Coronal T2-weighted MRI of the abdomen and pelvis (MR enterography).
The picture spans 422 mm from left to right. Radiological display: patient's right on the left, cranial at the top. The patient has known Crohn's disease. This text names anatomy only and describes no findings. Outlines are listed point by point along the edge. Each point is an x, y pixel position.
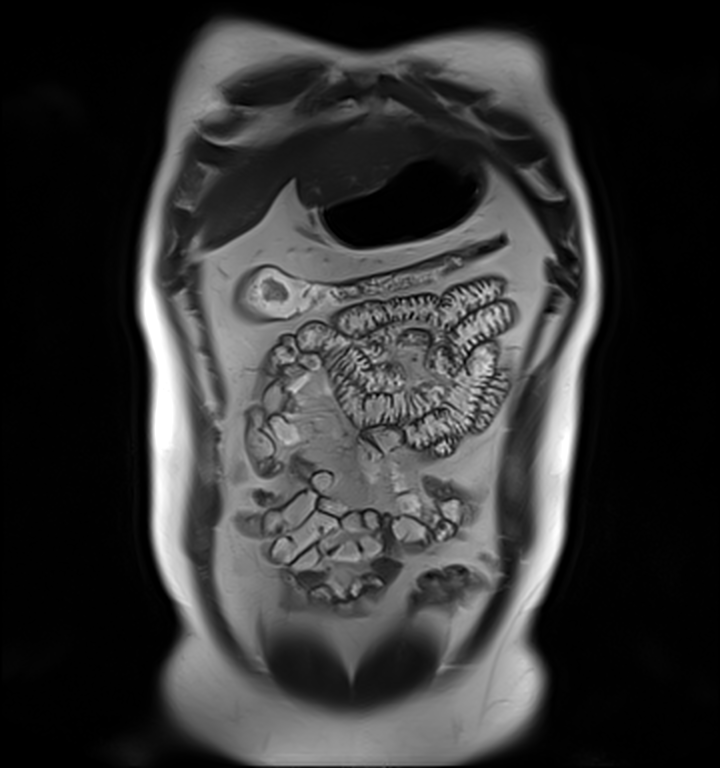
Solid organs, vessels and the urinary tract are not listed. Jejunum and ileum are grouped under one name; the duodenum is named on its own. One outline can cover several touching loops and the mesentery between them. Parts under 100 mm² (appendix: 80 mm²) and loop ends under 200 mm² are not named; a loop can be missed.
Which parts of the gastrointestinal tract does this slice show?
This slice shows the stomach, the small intestine on both sides of the midline, the transverse colon on both sides of the midline and the sigmoid colon to the left of the midline.
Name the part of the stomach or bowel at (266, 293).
Transverse colon.
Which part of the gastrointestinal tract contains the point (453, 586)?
Sigmoid colon.
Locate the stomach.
Outline 446,146 473,148 487,176 487,189 461,223 425,239 373,249 348,249 326,233 320,223 324,206 348,194 371,190 404,164.
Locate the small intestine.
Outline 392,452 401,464 407,491 421,500 421,515 416,522 427,524 432,519 434,500 422,487 422,478 435,476 442,482 453,478 467,492 475,512 473,523 469,527 460,525 453,537 438,539 423,553 406,555 402,551 399,561 403,569 379,601 368,599 365,593 359,598 357,605 367,614 365,617 336,617 331,611 294,613 280,607 278,602 286,587 280,570 288,566 266,561 260,546 286,536 274,533 250,539 232,521 238,512 263,514 272,509 252,501 252,488 259,486 264,492 279,494 281,501 272,508 291,500 298,490 309,488 290,473 290,456 297,454 302,460 313,462 316,470 333,474 333,487 318,496 339,500 348,512 375,508 384,514 401,516 396,498 392,497 394,482 388,465, excluding the area inside outline 320,528 324,536 337,532 342,528 350,532 363,530 364,528 373,530 371,535 362,537 357,545 353,539 348,539 336,545 333,549 328,549 325,555 334,564 359,562 366,558 375,558 371,562 371,567 377,572 377,575 375,573 364,573 363,575 360,573 359,577 349,584 346,591 332,573 332,570 322,565; outline 492,272 505,276 505,291 497,299 513,300 521,319 513,329 493,338 499,342 499,363 493,369 509,372 509,393 483,435 470,431 459,442 459,451 443,459 428,459 427,449 414,449 406,441 385,454 377,481 370,483 358,457 358,434 364,430 342,411 340,398 330,385 332,372 324,365 312,369 309,379 291,396 297,404 295,413 281,414 299,432 295,447 280,443 265,420 265,431 275,444 273,459 283,466 281,475 262,477 252,473 244,453 246,408 262,405 262,392 272,381 262,367 262,358 278,345 280,336 293,336 306,320 321,320 333,330 328,323 330,314 368,298 387,302 400,294 420,292 433,292 443,298 444,288 452,282 467,282, excluding the area inside outline 422,318 427,318 429,323 433,324 434,326 441,326 442,330 447,330 443,332 443,335 439,341 434,339 434,336 430,333 428,324 425,321 418,321 and outline 392,338 397,338 397,345 407,350 408,354 425,356 425,363 432,374 453,376 461,372 459,377 455,381 445,383 432,379 419,387 406,387 406,370 403,365 374,365 385,360 388,355 386,348 380,344 387,344.